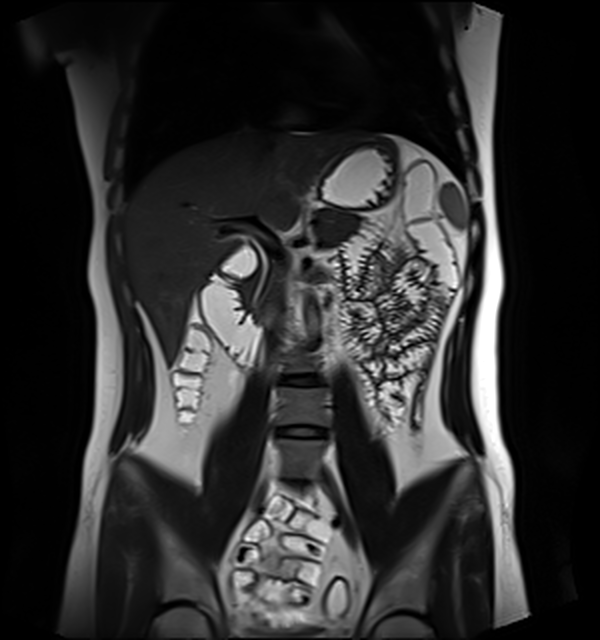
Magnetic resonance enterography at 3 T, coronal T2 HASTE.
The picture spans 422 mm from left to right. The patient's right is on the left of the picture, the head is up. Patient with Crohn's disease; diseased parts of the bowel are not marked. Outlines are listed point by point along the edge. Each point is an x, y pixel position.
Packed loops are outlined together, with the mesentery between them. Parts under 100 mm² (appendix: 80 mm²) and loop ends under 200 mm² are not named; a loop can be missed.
Seen on this image: the stomach, the duodenum on both sides of the midline, the small bowel on both sides of the midline, the ascending colon on the patient's right, the descending colon on the patient's left and the sigmoid colon on the patient's left.
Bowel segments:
- Stomach: outline (378, 138) (391, 138) (399, 150) (399, 177) (393, 197) (385, 205) (369, 211) (338, 209) (320, 201) (316, 188) (326, 170) (354, 146)
- Duodenum: outline (242, 242) (251, 242) (261, 256) (259, 271) (251, 279) (235, 284) (245, 307) (263, 326) (259, 365) (253, 369) (238, 367) (226, 355) (204, 325) (196, 301) (198, 290) (218, 267) (218, 262); outline (340, 246) (341, 279) (334, 279) (330, 273) (330, 262) (336, 257) (336, 250)
- Small bowel: outline (274, 494) (283, 494) (298, 506) (311, 504) (331, 530) (327, 551) (321, 560) (321, 579) (303, 608) (305, 621) (291, 627) (270, 627) (259, 615) (238, 609) (228, 583) (234, 548) (242, 532) (264, 513), excluding the area inside outline (272, 522) (279, 522) (280, 524) (285, 524) (289, 528) (289, 531) (282, 531) (277, 536) (277, 543) (279, 544) (279, 547) (282, 550) (285, 550) (287, 553) (285, 555) (282, 555) (277, 551) (272, 551) (271, 553) (268, 553) (264, 557) (260, 542) (267, 540) (274, 533) (274, 526) (272, 525) and outline (260, 562) (263, 562) (265, 564) (265, 569) (267, 571) (260, 573) (259, 571) (256, 571) (254, 569) (254, 566) (256, 564) (259, 564); outline (368, 222) (379, 224) (388, 236) (405, 240) (413, 248) (415, 255) (431, 270) (427, 282) (429, 295) (447, 308) (437, 347) (431, 350) (419, 372) (419, 381) (411, 401) (407, 402) (403, 421) (389, 433) (380, 431) (376, 412) (364, 401) (360, 380) (344, 349) (338, 325) (338, 290) (344, 279) (342, 246) (338, 246)
- Ascending colon: outline (200, 318) (203, 329) (211, 338) (211, 355) (203, 374) (197, 415) (191, 425) (182, 427) (176, 421) (174, 390) (168, 376) (178, 363) (186, 326)
- Descending colon: outline (412, 152) (429, 160) (437, 172) (433, 213) (449, 236) (461, 278) (449, 307) (430, 295) (428, 282) (432, 268) (418, 255) (406, 235) (400, 211) (404, 182) (408, 181) (412, 165); outline (432, 350) (435, 350) (435, 355) (429, 374) (429, 383) (425, 390) (423, 423) (421, 431) (414, 433) (410, 429) (412, 398) (422, 379) (422, 368) (426, 365) (426, 360)
- Sigmoid colon: outline (334, 576) (343, 576) (347, 580) (351, 603) (341, 619) (330, 621) (320, 609) (320, 600) (328, 582)